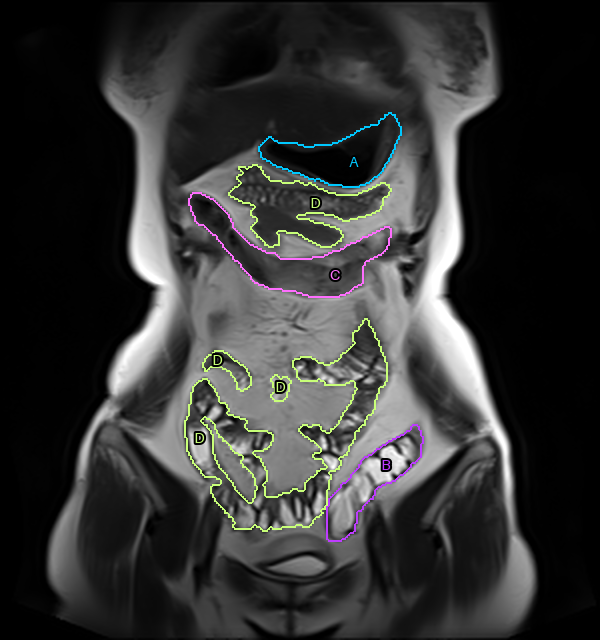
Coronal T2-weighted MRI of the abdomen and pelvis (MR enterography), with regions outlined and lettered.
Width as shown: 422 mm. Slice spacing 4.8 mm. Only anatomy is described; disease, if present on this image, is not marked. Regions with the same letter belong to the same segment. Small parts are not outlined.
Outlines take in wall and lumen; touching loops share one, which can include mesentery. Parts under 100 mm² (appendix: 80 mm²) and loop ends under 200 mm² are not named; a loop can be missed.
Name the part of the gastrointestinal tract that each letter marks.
A: stomach
B: sigmoid colon
C: transverse colon
D: small bowel